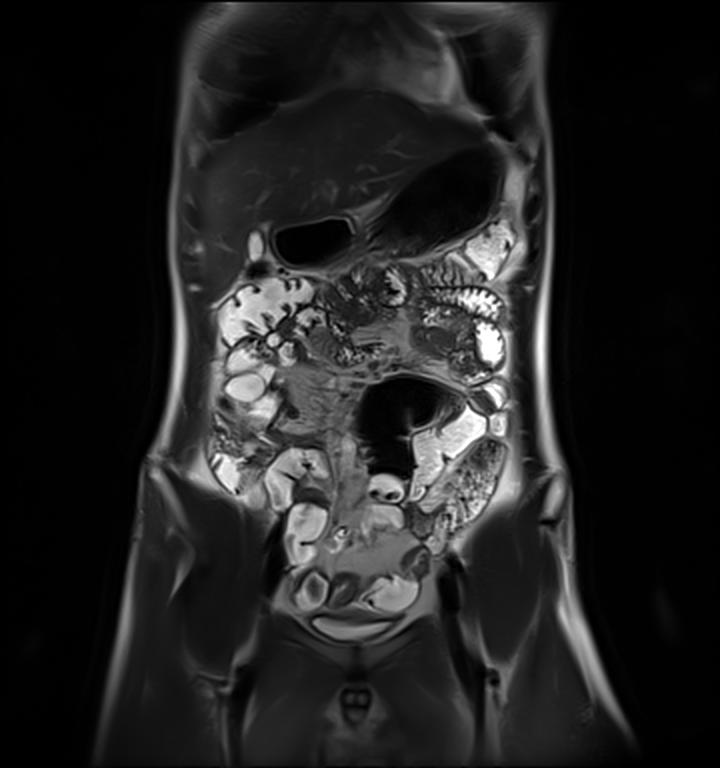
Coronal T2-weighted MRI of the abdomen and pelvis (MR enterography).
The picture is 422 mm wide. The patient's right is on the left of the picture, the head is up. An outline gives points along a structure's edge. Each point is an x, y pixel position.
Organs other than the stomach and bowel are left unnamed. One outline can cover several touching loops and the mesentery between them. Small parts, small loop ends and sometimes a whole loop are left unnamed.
The slice passes through the stomach on both sides of the midline, the small intestine on both sides of the midline, the cecum to the right of the midline, the transverse colon on both sides of the midline, the descending colon to the left of the midline and the sigmoid colon.
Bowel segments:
- Stomach: outline (480, 142) (491, 142) (505, 156) (503, 193) (495, 211) (457, 241) (419, 257) (358, 251) (337, 265) (321, 269) (292, 269) (272, 255) (268, 243) (272, 224) (326, 212) (343, 212) (359, 224) (370, 210) (381, 206) (422, 168)
- Small intestine: outline (444, 254) (448, 262) (461, 270) (466, 282) (483, 284) (505, 304) (501, 320) (505, 363) (499, 373) (509, 390) (507, 407) (494, 413) (491, 421) (478, 415) (472, 400) (452, 377) (448, 364) (430, 359) (412, 347) (410, 320) (403, 313) (391, 321) (380, 319) (356, 327) (349, 334) (356, 344) (377, 344) (381, 348) (369, 361) (340, 367) (318, 357) (315, 361) (280, 367) (277, 377) (285, 384) (289, 401) (299, 410) (299, 419) (288, 423) (285, 429) (290, 434) (317, 434) (331, 460) (331, 477) (327, 481) (305, 482) (319, 488) (329, 500) (329, 525) (317, 540) (313, 563) (328, 576) (351, 572) (367, 580) (376, 574) (403, 572) (408, 550) (418, 544) (433, 556) (431, 571) (421, 580) (417, 601) (395, 619) (329, 607) (309, 613) (300, 611) (290, 599) (282, 520) (269, 509) (242, 505) (234, 495) (242, 485) (242, 456) (234, 428) (242, 419) (244, 408) (224, 393) (222, 364) (240, 338) (265, 338) (277, 332) (300, 308) (316, 299) (320, 282) (333, 282) (358, 262) (419, 266); outline (334, 526) (345, 526) (353, 532) (351, 545) (339, 553) (330, 553) (326, 547) (326, 536); outline (372, 474) (391, 474) (401, 482) (407, 529) (382, 529) (364, 541) (358, 535) (358, 524) (366, 505) (366, 482)
- Cecum: outline (214, 410) (223, 412) (233, 426) (235, 447) (225, 450) (235, 458) (241, 476) (241, 485) (233, 493) (222, 489) (204, 457) (204, 438) (214, 425) (210, 415)
- Transverse colon: outline (280, 274) (317, 278) (319, 291) (315, 299) (286, 317) (267, 335) (240, 337) (229, 353) (218, 359) (214, 344) (216, 308) (220, 302) (250, 280); outline (498, 206) (507, 206) (513, 212) (517, 241) (501, 273) (491, 281) (478, 281) (469, 269) (448, 261) (446, 254) (487, 224)
- Descending colon: outline (498, 412) (505, 412) (509, 418) (509, 429) (503, 438) (505, 453) (482, 453) (476, 442) (490, 433) (488, 426)
- Sigmoid colon: outline (390, 376) (415, 376) (440, 386) (459, 386) (477, 415) (489, 420) (489, 433) (475, 438) (477, 451) (505, 454) (497, 495) (491, 505) (473, 523) (456, 527) (447, 538) (445, 549) (433, 555) (408, 529) (402, 482) (391, 473) (368, 475) (372, 452) (354, 433) (354, 416) (364, 386) (379, 384), excluding the area inside outline (436, 416) (439, 416) (439, 419) (437, 420) (437, 423) (433, 427) (428, 427) (427, 429) (422, 429) (422, 428) (425, 428) (426, 424) (429, 424) (430, 420) (433, 420) and outline (410, 424) (411, 424) (412, 428) (415, 428) (416, 430) (419, 430) (419, 431) (416, 431) (413, 434) (413, 437) (411, 438) (411, 447) (410, 447) (410, 440) (408, 439) (408, 434) (410, 433)